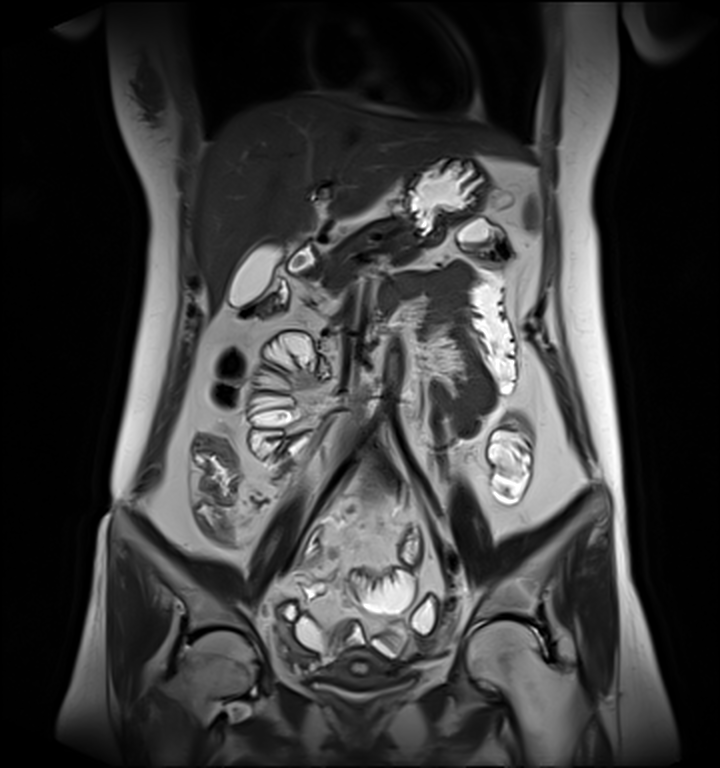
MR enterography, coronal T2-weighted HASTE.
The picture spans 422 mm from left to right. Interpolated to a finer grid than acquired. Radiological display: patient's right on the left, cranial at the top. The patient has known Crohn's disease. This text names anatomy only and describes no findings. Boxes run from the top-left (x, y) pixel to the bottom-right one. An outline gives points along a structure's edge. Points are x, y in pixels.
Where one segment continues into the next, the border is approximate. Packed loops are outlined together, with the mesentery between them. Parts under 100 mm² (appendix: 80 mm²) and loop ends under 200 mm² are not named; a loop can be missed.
Seen on this image: the stomach on the patient's left, the duodenum on the patient's right, the small intestine on both sides of the midline, the cecum on the patient's right, the ascending colon on the patient's right, the transverse colon on both sides of the midline, the descending colon on the patient's left and the sigmoid colon on the patient's left.
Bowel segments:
- Stomach: box (404, 154) to (493, 243)
- Duodenum: box (284, 240) to (319, 277)
- Small intestine: outline 284,328 301,328 319,340 323,353 331,360 333,377 320,383 305,373 297,376 291,393 301,417 286,427 285,433 313,430 315,439 295,458 285,477 274,479 272,470 256,459 246,445 244,402 262,344; outline 410,524 421,530 423,559 415,572 419,582 417,599 401,616 411,630 405,651 395,659 388,659 371,647 360,647 348,649 333,659 320,659 315,653 300,647 290,633 290,624 276,615 276,604 286,598 297,598 301,607 328,632 338,622 350,618 361,622 368,638 388,627 389,617 368,613 358,605 346,578 356,566 365,566 374,572 395,566 398,563 398,542; box (300, 526) to (327, 599); outline 456,260 475,270 471,287 463,292 467,296 465,331 483,354 489,379 501,394 495,409 481,418 481,427 473,437 458,437 454,433 448,412 434,401 430,391 430,384 439,380 452,396 456,393 452,376 462,369 462,354 448,333 452,324 444,323 427,339 418,339 418,326 430,305 427,297 416,295 408,299 391,321 382,317 376,307 380,284 390,274 410,268 441,272
- Cecum: box (192, 498) to (231, 543)
- Ascending colon: box (190, 432) to (241, 507); box (208, 346) to (247, 411)
- Transverse colon: outline 282,278 291,284 289,313 278,313 269,319 238,317 240,308 275,292; outline 476,216 487,216 501,224 513,250 503,268 501,310 517,340 519,373 517,385 509,395 498,393 490,379 480,349 480,332 472,327 470,290 478,281 478,272 470,258 460,253 454,237 460,226
- Descending colon: box (486, 410) to (535, 505)
- Sigmoid colon: box (408, 592) to (441, 637)